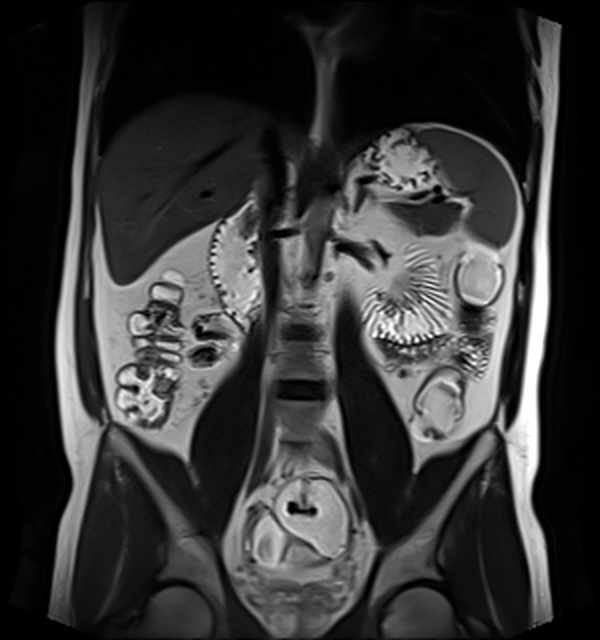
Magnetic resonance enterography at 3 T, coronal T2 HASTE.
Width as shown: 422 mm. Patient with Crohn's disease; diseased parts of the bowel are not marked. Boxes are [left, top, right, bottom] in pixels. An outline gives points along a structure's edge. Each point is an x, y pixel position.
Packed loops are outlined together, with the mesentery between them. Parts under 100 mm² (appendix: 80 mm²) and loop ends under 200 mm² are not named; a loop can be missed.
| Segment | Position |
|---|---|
| stomach | box [360, 126, 437, 195] |
| duodenum | box [206, 198, 263, 331] |
| small bowel | box [184, 314, 243, 369]; outline 262,508 271,510 279,527 290,538 311,548 321,559 303,569 270,569 256,563 244,551 242,542 248,516; outline 410,246 425,248 439,262 441,285 447,290 453,306 451,329 466,334 487,330 491,334 489,361 481,377 470,377 457,365 437,361 390,365 364,329 362,304 368,290 375,288 387,292 392,298 399,298 408,285 404,256 |
| cecum | box [114, 388, 173, 429] |
| ascending colon | box [114, 268, 185, 399] |
| descending colon | box [412, 364, 469, 423]; box [454, 242, 505, 333] |
| sigmoid colon | outline 306,476 329,478 349,508 349,541 343,553 333,559 322,557 305,543 290,537 272,513 278,492 288,482; box [408, 414, 455, 443] |